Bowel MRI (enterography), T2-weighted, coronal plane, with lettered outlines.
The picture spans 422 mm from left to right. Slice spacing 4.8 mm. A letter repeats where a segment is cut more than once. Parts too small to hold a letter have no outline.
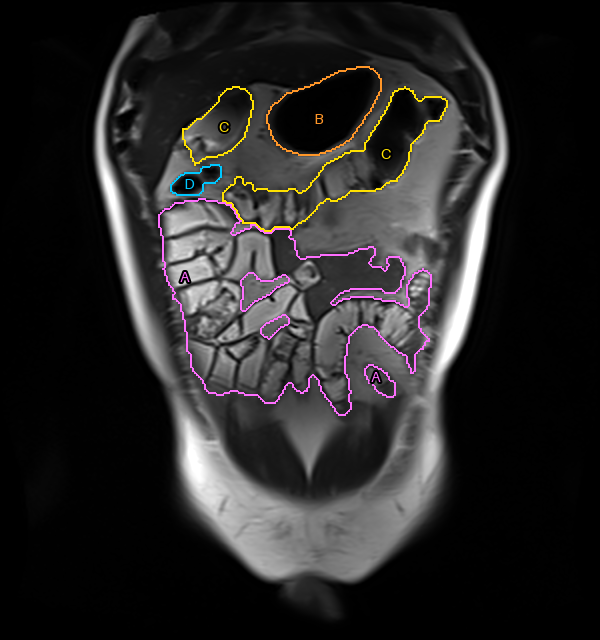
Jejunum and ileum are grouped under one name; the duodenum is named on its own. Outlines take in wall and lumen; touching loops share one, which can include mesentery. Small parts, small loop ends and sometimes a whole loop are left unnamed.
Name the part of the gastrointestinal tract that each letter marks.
A: jejunum/ileum
B: stomach
C: transverse colon
D: ascending colon